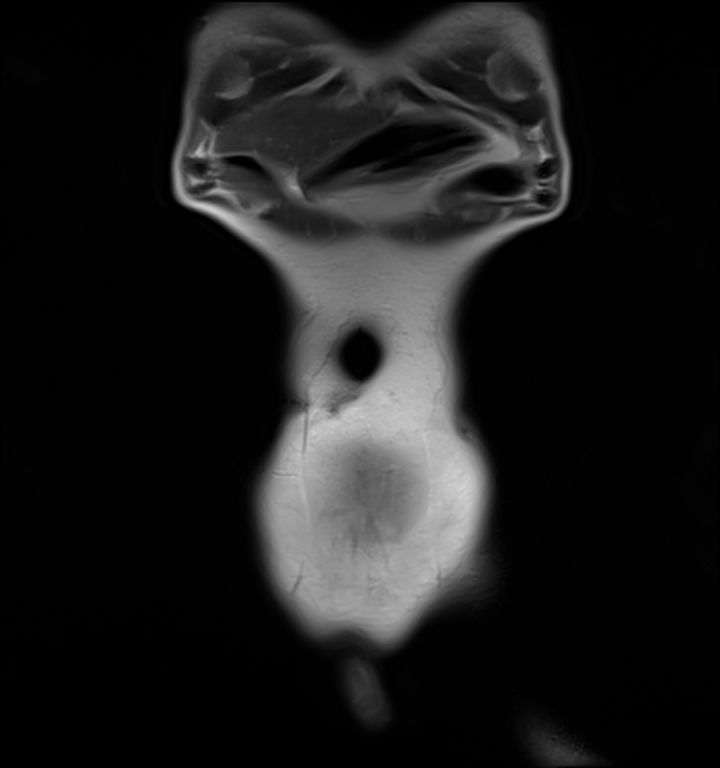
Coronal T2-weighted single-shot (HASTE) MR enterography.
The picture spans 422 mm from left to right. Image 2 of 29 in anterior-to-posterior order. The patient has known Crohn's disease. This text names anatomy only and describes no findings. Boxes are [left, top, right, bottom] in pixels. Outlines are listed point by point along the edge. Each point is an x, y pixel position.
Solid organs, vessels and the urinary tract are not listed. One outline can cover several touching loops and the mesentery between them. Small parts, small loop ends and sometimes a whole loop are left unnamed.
Seen on this image: the stomach on both sides of the midline.
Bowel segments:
- Stomach: outline 438,116 455,116 469,124 475,130 479,147 451,167 391,185 337,193 306,193 300,187 302,172 308,166 359,144 386,124 404,118